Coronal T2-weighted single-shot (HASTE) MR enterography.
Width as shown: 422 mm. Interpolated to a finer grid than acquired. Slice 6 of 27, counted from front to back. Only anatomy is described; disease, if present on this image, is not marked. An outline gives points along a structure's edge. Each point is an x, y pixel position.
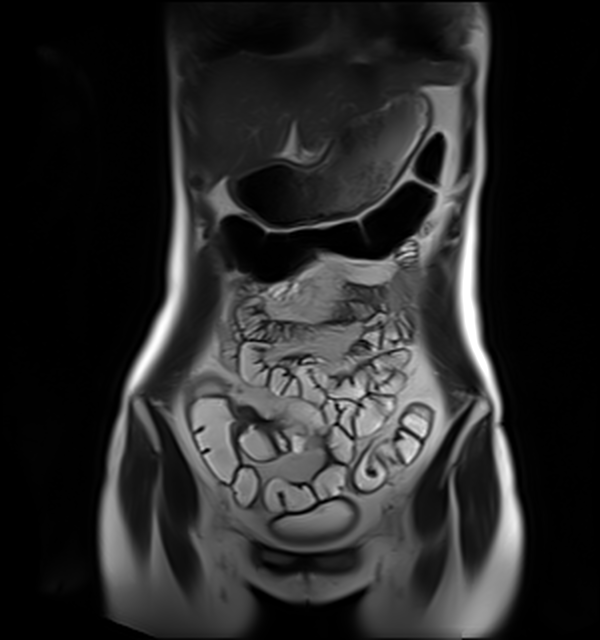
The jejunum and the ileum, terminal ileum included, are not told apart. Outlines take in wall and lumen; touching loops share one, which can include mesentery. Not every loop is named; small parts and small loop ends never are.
{"stomach": "outline (410, 92) (427, 96) (431, 104) (431, 125) (399, 179) (373, 205) (357, 215) (297, 227) (270, 227) (238, 207) (228, 195) (226, 182) (232, 174) (270, 160) (291, 160) (304, 168) (315, 168) (356, 118) (373, 112) (394, 96)", "small intestine (jejunum and ileum)": "outline (408, 240) (419, 244) (419, 271) (409, 300) (415, 331) (409, 344) (411, 359) (403, 368) (407, 383) (397, 394) (395, 409) (387, 421) (373, 435) (355, 442) (355, 457) (349, 466) (347, 487) (339, 495) (299, 513) (270, 513) (259, 501) (249, 509) (236, 505) (232, 486) (238, 477) (238, 452) (232, 404) (249, 404) (264, 418) (287, 418) (290, 408) (298, 400) (278, 397) (267, 387) (248, 385) (220, 363) (218, 330) (226, 323) (234, 303) (230, 282) (248, 276) (262, 284) (275, 284) (290, 278) (299, 282) (299, 291) (287, 301) (266, 297) (265, 311) (272, 320) (309, 324) (311, 331) (299, 341) (276, 343) (265, 354) (268, 364) (275, 364) (282, 356) (290, 354) (313, 354) (325, 360) (325, 369) (330, 374) (349, 372) (344, 354) (364, 328) (359, 321) (349, 325) (326, 323) (332, 319) (338, 302) (346, 297) (342, 286) (346, 282) (366, 286) (389, 282) (400, 269) (394, 261) (394, 254), excluding the area inside outline (310, 444) (317, 444) (325, 452) (325, 461) (309, 481) (290, 481) (274, 475) (262, 483) (258, 470) (251, 463) (244, 463) (242, 459) (245, 456) (252, 462) (265, 464) (286, 454) (301, 454)", "cecum": "outline (234, 416) (231, 437) (237, 452) (237, 477) (230, 489) (202, 463) (188, 430) (215, 428) (233, 420)", "ascending colon": "outline (204, 374) (213, 374) (225, 382) (233, 419) (215, 427) (188, 429) (186, 398) (190, 386)", "transverse colon": "outline (434, 132) (441, 132) (447, 140) (441, 181) (435, 188) (435, 207) (417, 233) (408, 237) (385, 259) (326, 255) (299, 275) (275, 283) (262, 283) (245, 273) (224, 271) (220, 267) (214, 236) (224, 214) (243, 214) (268, 232) (291, 232) (357, 220) (381, 204) (402, 182) (416, 179) (412, 173) (414, 158)", "sigmoid colon": "outline (412, 402) (423, 402) (435, 412) (431, 433) (421, 453) (411, 465) (394, 467) (377, 491) (367, 495) (352, 491) (350, 472) (360, 454) (374, 442) (389, 438) (398, 425) (398, 416)"}